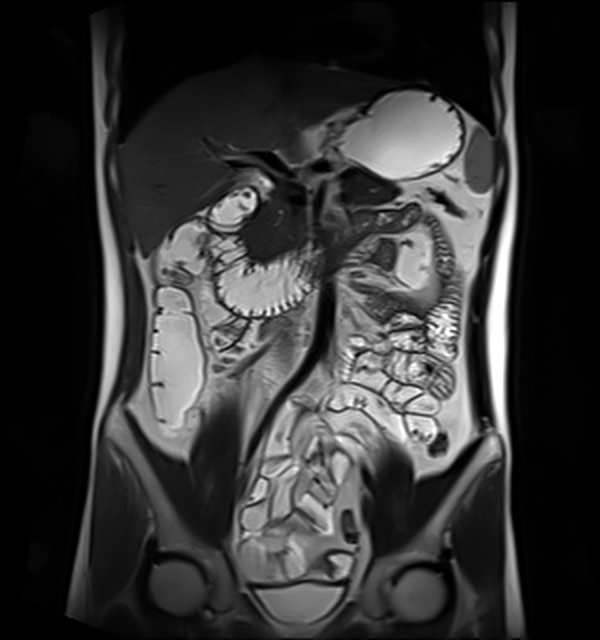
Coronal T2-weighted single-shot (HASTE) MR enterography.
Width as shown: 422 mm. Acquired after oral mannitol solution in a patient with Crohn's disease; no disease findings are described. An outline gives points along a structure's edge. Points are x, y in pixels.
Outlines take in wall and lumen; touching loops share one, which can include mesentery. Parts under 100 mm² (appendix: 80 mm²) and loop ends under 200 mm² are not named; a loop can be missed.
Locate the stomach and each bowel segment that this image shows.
The stomach occupies outline 392,88 433,90 447,96 459,108 465,124 465,141 453,163 441,173 411,181 388,181 359,163 344,159 336,151 334,134 338,126 359,114 384,92 393,92.
The duodenum appears in 2 parts: outline 242,184 255,184 261,190 261,205 253,212 245,228 245,243 254,262 275,258 286,250 301,248 306,242 323,246 323,263 317,270 319,277 313,291 305,296 301,305 269,321 240,321 224,311 212,297 210,270 204,257 210,226 200,217 200,212 205,214 226,192; outline 410,200 419,202 421,215 403,233 370,233 343,255 336,251 340,247 336,226 350,210 399,208.
The small intestine (jejunum and ileum) appears in 2 parts: outline 206,270 209,270 211,297 224,312 240,322 269,322 285,316 281,327 261,355 255,359 244,359 223,371 214,369 214,354 210,351 208,336 202,327 198,311 196,276; outline 422,214 437,218 457,259 465,266 457,314 457,353 451,360 457,383 451,397 439,406 437,419 441,429 431,443 412,441 403,445 386,439 380,431 365,455 347,470 331,508 333,533 305,546 310,564 328,554 343,552 344,548 353,556 353,569 341,585 336,585 331,577 300,577 287,583 254,583 248,579 236,553 238,516 246,507 246,492 256,479 276,412 292,394 305,394 318,406 325,402 344,336 348,330 366,323 358,309 360,300 352,293 342,271 346,254 370,234 377,234 380,240 393,240 397,248 395,263 389,269 381,270 391,280 389,295 402,306 425,316 440,301 444,280 436,271 438,238, excluding the area inside outline 304,410 319,410 319,415 331,426 335,449 322,457 322,440 314,435 307,442 303,457 294,461 290,447 290,430.
The cecum occupies outline 170,418 183,418 185,425 175,437 164,437 156,427 156,422.
The ascending colon lies at outline 152,252 159,254 170,266 175,264 193,276 187,285 179,287 185,288 193,298 199,335 207,356 205,391 199,403 185,417 157,421 150,399 148,373 150,320 154,315 154,306 150,303 154,286 148,279.
The transverse colon lies in 2 separate regions: outline 192,214 199,214 209,226 203,250 207,269 199,275 192,275 175,263 170,265 158,253 164,234 169,234 174,226; outline 418,220 427,222 437,238 435,271 443,280 439,301 425,315 416,313 390,295 394,280 382,271 389,270 396,263 398,248 393,239 380,236 403,234.
The descending colon lies at outline 426,186 443,188 447,197 463,208 465,213 458,217 442,211 432,201 430,192 424,189.
The sigmoid colon appears in 2 parts: outline 350,506 359,528 359,543 344,541 340,531 342,510; outline 444,430 447,432 447,447 443,453 434,457 428,453 426,446.